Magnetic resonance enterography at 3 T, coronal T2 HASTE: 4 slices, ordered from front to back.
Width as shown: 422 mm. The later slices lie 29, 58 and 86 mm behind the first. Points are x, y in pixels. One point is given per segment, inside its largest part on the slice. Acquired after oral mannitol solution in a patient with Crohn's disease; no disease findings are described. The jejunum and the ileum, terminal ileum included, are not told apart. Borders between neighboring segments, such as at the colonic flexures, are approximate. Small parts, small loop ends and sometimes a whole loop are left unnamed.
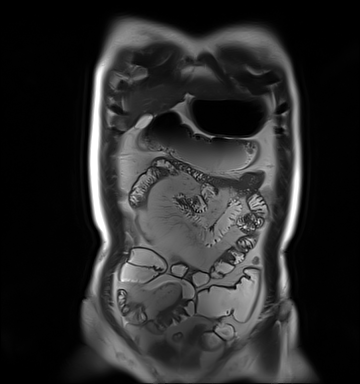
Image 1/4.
Stomach (246, 116), small intestine (123, 278), transverse colon (166, 132), descending colon (254, 274), sigmoid colon (215, 302).
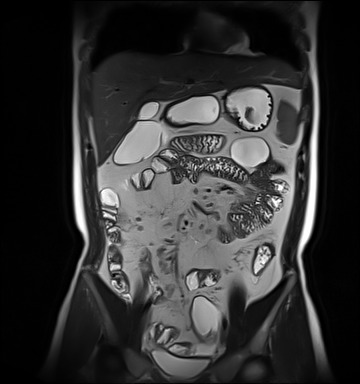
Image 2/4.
Stomach (250, 108), small intestine (280, 188), ascending colon (123, 155), transverse colon (248, 152), descending colon (264, 253), sigmoid colon (206, 318).
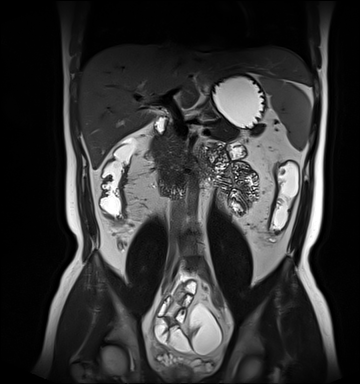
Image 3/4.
Stomach (239, 98), duodenum (206, 155), small intestine (235, 151), appendix (121, 245), cecum (118, 220), ascending colon (114, 173), descending colon (286, 174), sigmoid colon (205, 335).
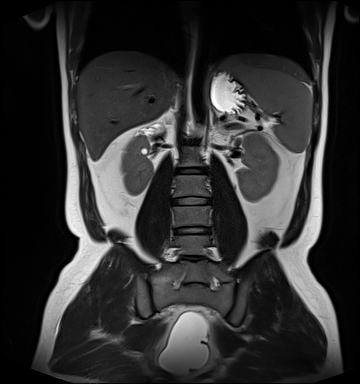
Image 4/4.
Stomach (227, 95), duodenum (156, 127), sigmoid colon (197, 321), rectum (184, 354).
Summary: stomach (images 1, 2, 3 and 4); duodenum (images 3 and 4); small intestine (images 1, 2 and 3); appendix (image 3); cecum (image 3); ascending colon (images 2 and 3); transverse colon (images 1 and 2); descending colon (images 1, 2 and 3); sigmoid colon (images 1, 2, 3 and 4); rectum (image 4).